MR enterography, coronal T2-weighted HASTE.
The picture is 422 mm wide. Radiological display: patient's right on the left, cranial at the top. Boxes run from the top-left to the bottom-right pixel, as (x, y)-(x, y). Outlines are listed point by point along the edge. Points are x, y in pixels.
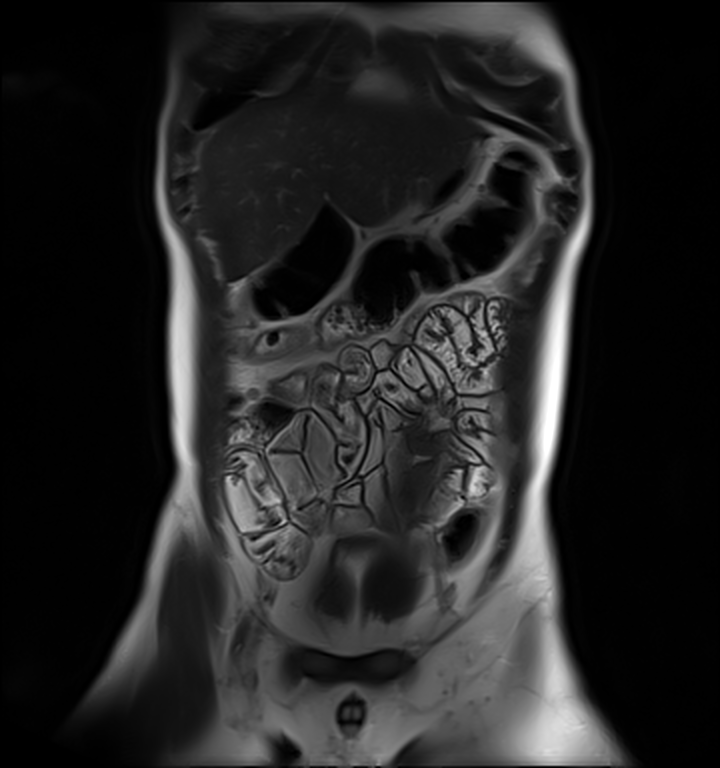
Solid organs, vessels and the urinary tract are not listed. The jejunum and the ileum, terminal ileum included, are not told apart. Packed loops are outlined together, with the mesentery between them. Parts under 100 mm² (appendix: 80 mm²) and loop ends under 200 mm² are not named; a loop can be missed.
This slice shows the stomach on the left side, the jejunum/ileum on both sides, the transverse colon on both sides and the descending colon on the left side.
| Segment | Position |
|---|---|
| stomach | outline (462, 160) (469, 160) (471, 166) (465, 183) (449, 201) (430, 205) (428, 200) (432, 188) |
| jejunum/ileum | outline (464, 290) (505, 296) (513, 304) (509, 343) (497, 370) (497, 391) (491, 400) (493, 443) (489, 459) (495, 474) (491, 489) (453, 513) (434, 517) (430, 496) (438, 470) (431, 461) (412, 459) (393, 474) (373, 525) (361, 535) (338, 537) (324, 533) (313, 540) (309, 559) (297, 577) (276, 579) (268, 575) (242, 551) (222, 497) (226, 432) (230, 420) (244, 411) (244, 398) (250, 392) (263, 398) (270, 380) (292, 370) (335, 362) (346, 344) (369, 346) (382, 338) (403, 342) (402, 328) (412, 314), minus the area inside outline (434, 416) (447, 420) (447, 425) (445, 427) (436, 427) (434, 429) (432, 427) (432, 418) |
| transverse colon | outline (326, 204) (347, 220) (355, 234) (353, 253) (343, 277) (309, 311) (279, 321) (260, 319) (242, 297) (244, 284) (279, 260); box (246, 326)-(309, 363); outline (512, 142) (537, 154) (541, 173) (533, 182) (533, 219) (505, 261) (495, 271) (456, 283) (445, 291) (422, 291) (385, 331) (363, 339) (346, 339) (327, 351) (316, 347) (316, 322) (330, 304) (348, 297) (364, 250) (388, 234) (413, 234) (441, 244) (444, 228) (472, 204) (488, 197) (488, 170) |
| descending colon | box (436, 506)-(487, 563) |